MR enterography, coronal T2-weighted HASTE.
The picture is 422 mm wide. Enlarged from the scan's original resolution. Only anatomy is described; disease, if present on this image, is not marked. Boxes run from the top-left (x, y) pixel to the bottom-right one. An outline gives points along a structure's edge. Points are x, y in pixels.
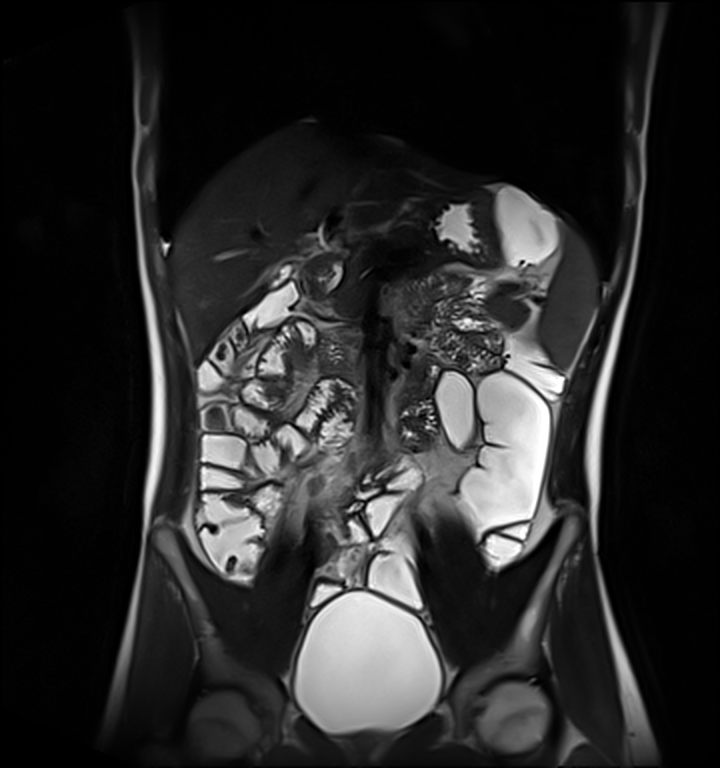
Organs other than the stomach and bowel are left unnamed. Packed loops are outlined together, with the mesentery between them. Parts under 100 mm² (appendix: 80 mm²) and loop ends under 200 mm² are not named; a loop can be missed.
{"stomach": "box (300, 256) to (325, 299); box (428, 190) to (503, 269)", "duodenum": "outline 322,254 337,254 345,262 343,283 325,297 322,295 322,280 326,260 316,259", "small intestine": "outline 290,316 309,318 324,340 335,342 343,350 343,361 335,373 347,378 357,390 355,433 341,455 314,451 301,463 283,468 281,479 287,507 268,531 259,511 243,503 234,505 228,499 230,490 248,485 246,466 250,457 250,442 234,429 228,392 252,375 260,338, excluding the area inside outline 312,356 317,358 317,371 309,389 301,394 305,401 289,423 278,423 276,412 290,403 298,372 310,363; outline 356,566 363,566 363,589 346,589 321,607 308,607 308,596 318,576 337,578 338,572 347,572; outline 438,272 481,276 487,282 485,309 503,330 503,367 490,371 479,381 470,381 457,369 446,369 435,378 431,401 441,433 431,449 415,454 425,472 423,487 395,514 373,551 365,547 342,551 336,547 329,561 318,567 314,560 320,553 322,538 326,534 340,535 340,506 348,499 360,472 387,462 402,449 396,429 398,396 410,368 426,349 428,302 432,295 426,278; box (482, 524) to (531, 569)", "cecum": "box (192, 496) to (265, 575)", "ascending colon": "outline 288,280 295,282 299,294 291,315 275,329 260,329 251,338 245,351 235,360 233,373 227,382 233,429 249,444 249,457 243,468 247,478 245,487 230,489 227,495 214,499 192,517 198,469 198,394 194,370 216,338 244,310 253,306 268,290", "descending colon": "box (494, 186) to (559, 273); outline 506,334 535,338 543,346 551,367 565,376 561,395 551,402 555,430 553,443 546,394 525,377 504,369 502,350", "sigmoid colon": "box (364, 528) to (425, 613); box (432, 370) to (475, 451); box (452, 368) to (551, 537)"}